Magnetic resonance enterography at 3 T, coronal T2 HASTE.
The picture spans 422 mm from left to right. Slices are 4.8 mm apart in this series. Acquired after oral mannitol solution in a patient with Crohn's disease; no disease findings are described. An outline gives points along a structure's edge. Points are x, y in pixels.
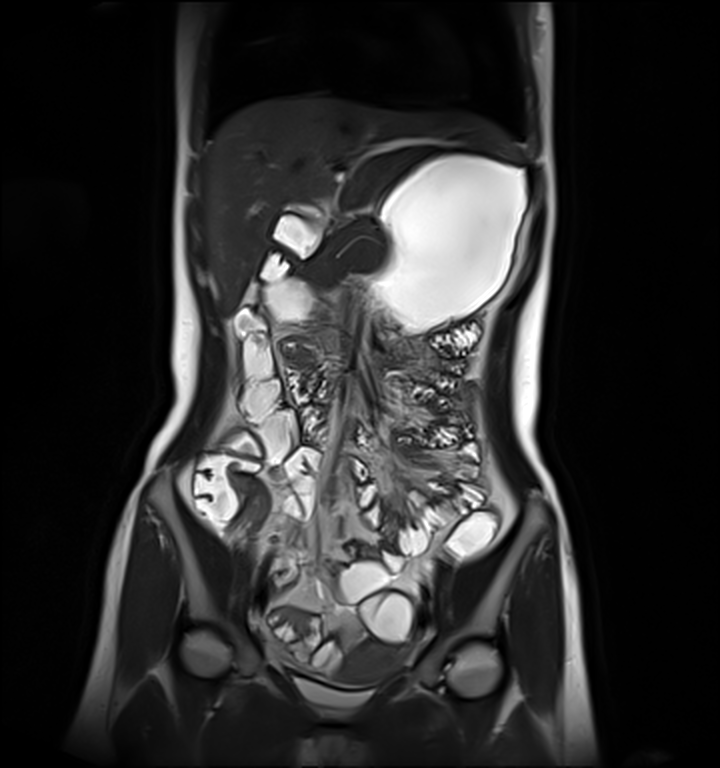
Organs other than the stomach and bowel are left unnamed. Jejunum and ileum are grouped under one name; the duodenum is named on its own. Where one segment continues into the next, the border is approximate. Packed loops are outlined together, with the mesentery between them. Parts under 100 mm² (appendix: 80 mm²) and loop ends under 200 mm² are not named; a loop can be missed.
This slice shows the stomach on both sides of the midline, the duodenum, the small intestine on both sides of the midline, the cecum on the patient's right, the ascending colon on the patient's right, the transverse colon on both sides of the midline and the sigmoid colon.
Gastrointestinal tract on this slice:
- Stomach: outline (270, 246) (293, 254) (297, 260) (295, 275) (309, 280) (319, 290) (317, 311) (295, 331) (276, 329) (266, 317) (266, 308) (256, 299) (260, 282) (254, 274); outline (448, 148) (465, 148) (527, 164) (531, 172) (529, 211) (521, 226) (513, 273) (503, 291) (465, 321) (434, 329) (421, 341) (404, 339) (368, 315) (350, 285) (352, 274) (346, 270) (371, 270) (382, 263) (388, 251) (388, 238) (376, 219) (378, 192) (418, 158)
- Duodenum: outline (286, 210) (295, 210) (319, 222) (325, 230) (325, 247) (309, 261) (296, 259) (293, 253) (276, 247) (268, 237) (276, 216)
- Small intestine: outline (230, 470) (259, 476) (269, 492) (269, 515) (259, 524) (257, 531) (235, 549) (230, 549) (224, 539) (224, 530) (242, 507) (242, 496) (230, 477); outline (278, 606) (297, 606) (325, 616) (325, 629) (341, 636) (343, 673) (339, 677) (324, 677) (294, 661) (282, 649) (266, 625) (266, 612); outline (276, 556) (291, 558) (297, 564) (295, 579) (285, 587) (274, 587) (270, 581) (274, 574) (268, 575) (268, 568); outline (284, 334) (301, 334) (322, 354) (335, 352) (341, 362) (341, 381) (331, 388) (323, 463) (319, 473) (309, 470) (315, 478) (317, 511) (307, 521) (292, 519) (282, 511) (284, 498) (292, 493) (284, 483) (282, 464) (302, 439) (292, 390) (284, 379) (282, 352) (276, 347) (276, 338); outline (466, 320) (479, 320) (483, 326) (481, 341) (469, 356) (461, 391) (467, 417) (471, 427) (479, 432) (485, 454) (485, 465) (477, 476) (477, 481) (485, 486) (485, 503) (438, 531) (429, 551) (414, 557) (391, 585) (368, 593) (353, 605) (338, 605) (332, 597) (334, 576) (324, 569) (324, 558) (349, 560) (350, 556) (340, 549) (346, 538) (376, 541) (354, 505) (354, 480) (348, 473) (350, 456) (357, 454) (365, 460) (377, 493) (385, 496) (400, 514) (408, 507) (408, 490) (423, 488) (429, 492) (428, 480) (434, 475) (418, 471) (392, 453) (390, 430) (423, 430) (432, 416) (423, 405) (396, 397) (382, 387) (386, 354) (398, 347) (382, 334) (389, 332) (406, 342) (423, 342) (427, 346) (430, 334), excluding the area inside outline (432, 354) (435, 354) (437, 356) (437, 367) (435, 369) (428, 369) (427, 373) (425, 374) (425, 379) (423, 381) (421, 379) (418, 379) (417, 377) (414, 377) (413, 379) (408, 379) (414, 372) (417, 372) (432, 357); outline (356, 418) (361, 418) (373, 432) (365, 449) (354, 449) (352, 445)
- Cecum: outline (196, 470) (229, 470) (229, 477) (241, 496) (241, 507) (223, 530) (223, 535) (194, 505) (196, 498) (190, 491) (190, 482) (192, 472)
- Ascending colon: outline (232, 416) (237, 416) (257, 440) (263, 452) (263, 457) (259, 458) (263, 471) (194, 469) (194, 456) (200, 450) (216, 447)
- Transverse colon: outline (242, 302) (253, 304) (269, 324) (271, 351) (287, 382) (285, 399) (301, 424) (299, 445) (281, 465) (273, 467) (264, 465) (262, 444) (250, 433) (236, 409) (238, 368) (230, 318); outline (464, 382) (477, 382) (479, 429) (472, 427) (468, 417) (462, 391)
- Sigmoid colon: outline (412, 572) (423, 572) (425, 581) (417, 582) (417, 595) (411, 598) (417, 604) (417, 623) (411, 639) (403, 645) (382, 645) (370, 637) (358, 621) (356, 602) (384, 588) (397, 588) (409, 594); outline (482, 506) (495, 506) (499, 510) (501, 529) (495, 539) (459, 563) (436, 557) (431, 567) (424, 569) (422, 562) (428, 557) (428, 552) (444, 541) (448, 530) (466, 512)